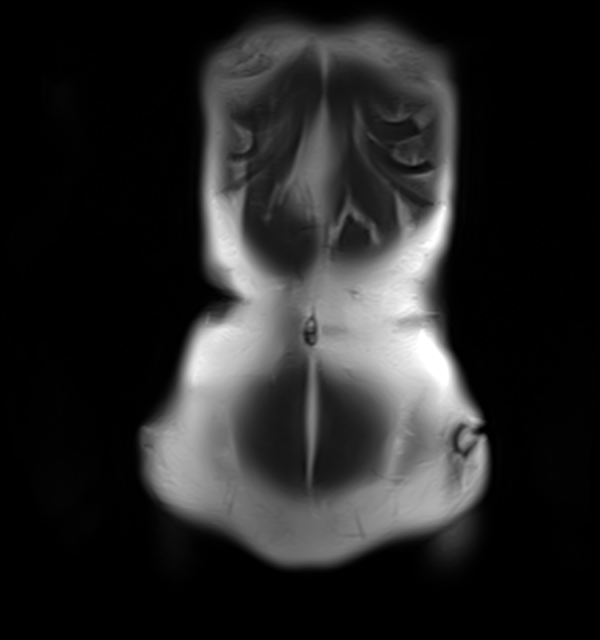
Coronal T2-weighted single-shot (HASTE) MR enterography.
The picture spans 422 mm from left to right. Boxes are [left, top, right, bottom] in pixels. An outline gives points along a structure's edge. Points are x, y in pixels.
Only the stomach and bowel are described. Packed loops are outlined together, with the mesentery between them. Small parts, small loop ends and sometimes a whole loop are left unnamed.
None of the segments from stomach to rectum is seen here.